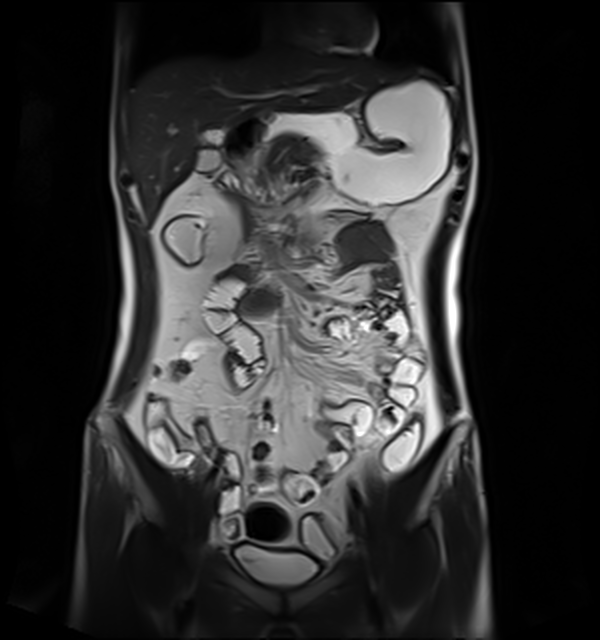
Magnetic resonance enterography at 3 T, coronal T2 HASTE.
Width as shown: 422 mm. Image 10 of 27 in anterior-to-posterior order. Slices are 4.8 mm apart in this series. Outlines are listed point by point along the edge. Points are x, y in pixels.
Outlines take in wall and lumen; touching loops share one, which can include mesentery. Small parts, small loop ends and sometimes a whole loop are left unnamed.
Bowel segments:
- Stomach: outline 416,76 433,78 447,90 455,110 457,137 447,175 429,193 409,203 383,207 354,203 332,187 318,152 307,141 291,135 260,141 262,126 252,117 258,110 345,110 361,124 360,106 368,94 376,88, not counting the area inside outline 364,132 367,134 367,137 373,142 373,145 368,145 367,143 364,143
- Duodenum: outline 248,118 259,122 261,139 243,159 228,161 224,155 226,138 236,126
- Small bowel: outline 148,392 167,398 173,421 190,436 194,435 194,418 205,416 217,445 233,450 239,456 243,468 243,537 226,541 218,535 216,500 222,472 204,457 195,439 191,449 197,454 197,461 191,473 174,471 150,453 142,425 142,408; outline 196,338 207,342 205,353 191,364 191,373 174,381 168,371 170,362 180,357 184,344; outline 262,238 271,242 271,249 265,254 265,269 259,283 279,292 281,303 267,315 247,318 263,338 267,369 251,387 234,391 222,365 226,346 208,331 202,319 202,300 216,274 241,262 248,250; outline 222,172 233,172 242,180 261,178 270,188 281,194 281,199 269,207 252,205 249,208 261,224 261,235 249,243 242,233 240,206 228,201 214,187 216,178; outline 264,410 273,416 271,429 260,429 256,423 256,416; outline 288,218 295,222 298,236 311,234 318,244 331,244 334,236 348,224 370,218 381,220 395,242 395,261 401,270 411,327 425,352 425,373 417,382 417,399 407,410 403,425 385,439 371,443 360,439 349,463 333,476 321,495 307,505 292,505 282,495 278,485 280,472 284,468 305,472 324,457 328,442 314,427 320,419 318,406 324,398 334,402 348,398 372,401 366,384 380,381 374,371 374,358 382,345 382,336 364,333 357,341 338,341 322,333 322,324 328,318 349,314 354,304 368,297 372,289 370,272 376,264 364,263 339,279 330,279 319,265 304,265 290,259 282,249 286,235 284,224; outline 342,372 355,372 361,378 361,385 340,385 338,378
- Transverse colon: outline 178,214 197,214 207,220 203,259 195,267 180,265 160,241 162,226; outline 332,210 353,210 369,216 369,219 334,225 326,219
- Descending colon: outline 414,412 423,414 425,420 423,443 407,467 397,473 388,473 382,469 378,459 380,448
- Sigmoid colon: outline 258,500 275,502 287,512 291,520 291,531 283,541 262,543 246,535 244,512 252,502; outline 258,440 265,440 271,446 269,457 261,461 252,459 250,455 254,442; outline 304,512 335,514 341,520 343,535 337,542 339,549 335,557 320,559 300,545 296,524